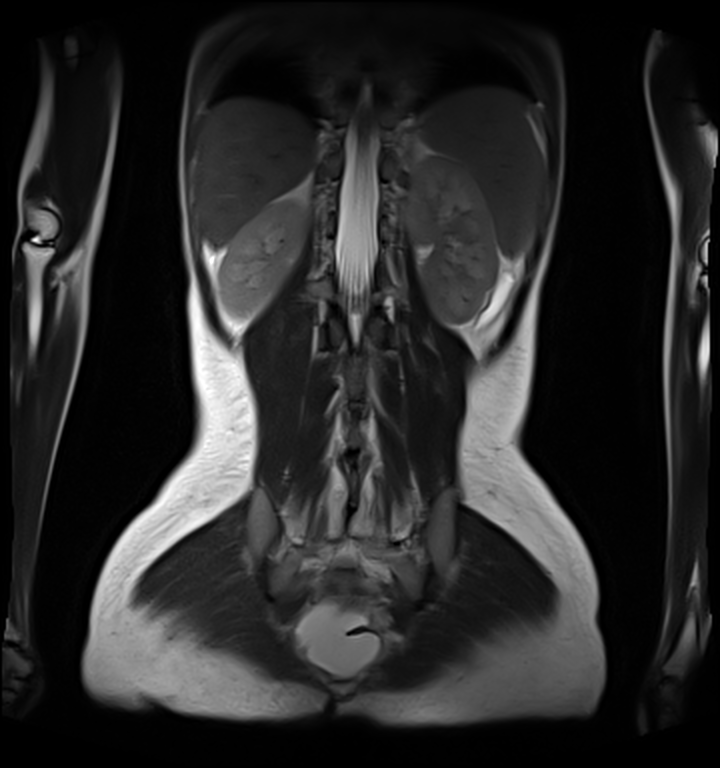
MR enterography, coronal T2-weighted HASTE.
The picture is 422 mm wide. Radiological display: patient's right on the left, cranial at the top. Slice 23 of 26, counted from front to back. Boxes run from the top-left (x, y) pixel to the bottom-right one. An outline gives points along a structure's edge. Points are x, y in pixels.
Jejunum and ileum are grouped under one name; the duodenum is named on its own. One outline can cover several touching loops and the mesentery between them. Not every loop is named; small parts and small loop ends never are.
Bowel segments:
- Descending colon: outline 504,270 515,278 513,289 497,319 478,331 474,329 474,320 488,303 494,284
- Rectum: box (290, 596) to (383, 681)